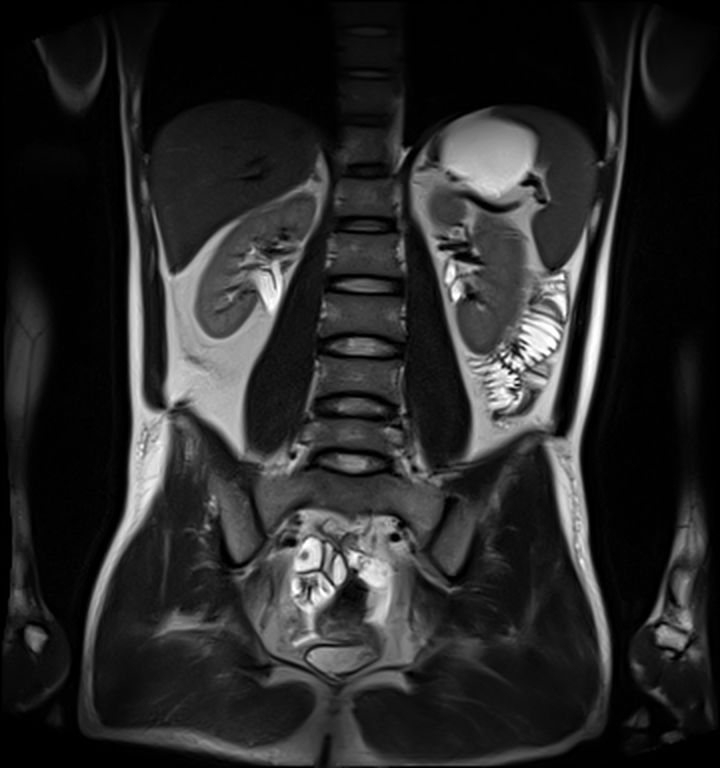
Magnetic resonance enterography at 3 T, coronal T2 HASTE.
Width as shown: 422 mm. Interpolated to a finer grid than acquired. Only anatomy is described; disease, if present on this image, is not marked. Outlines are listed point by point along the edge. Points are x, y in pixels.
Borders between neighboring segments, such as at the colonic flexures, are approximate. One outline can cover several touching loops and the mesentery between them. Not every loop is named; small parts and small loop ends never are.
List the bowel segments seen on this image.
The slice passes through the stomach on the left side, the small intestine on both sides, the descending colon on the left side, the sigmoid colon and the rectum.
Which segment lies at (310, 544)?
Small intestine.
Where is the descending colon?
Outline (528, 384) (539, 384) (541, 386) (539, 397) (533, 409) (527, 415) (518, 417) (505, 425) (494, 425) (490, 421) (490, 412) (492, 410) (509, 412) (517, 408) (526, 397) (526, 386); outline (558, 270) (567, 274) (569, 286) (569, 315) (565, 327) (557, 319) (548, 319) (526, 305) (536, 280).
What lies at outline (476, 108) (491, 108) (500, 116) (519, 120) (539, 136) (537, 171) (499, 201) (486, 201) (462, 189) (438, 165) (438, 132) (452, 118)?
Stomach.
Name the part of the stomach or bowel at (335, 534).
Sigmoid colon.
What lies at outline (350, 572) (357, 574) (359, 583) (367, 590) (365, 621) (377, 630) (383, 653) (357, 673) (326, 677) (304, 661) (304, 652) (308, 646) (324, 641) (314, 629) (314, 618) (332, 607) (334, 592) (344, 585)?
Rectum.